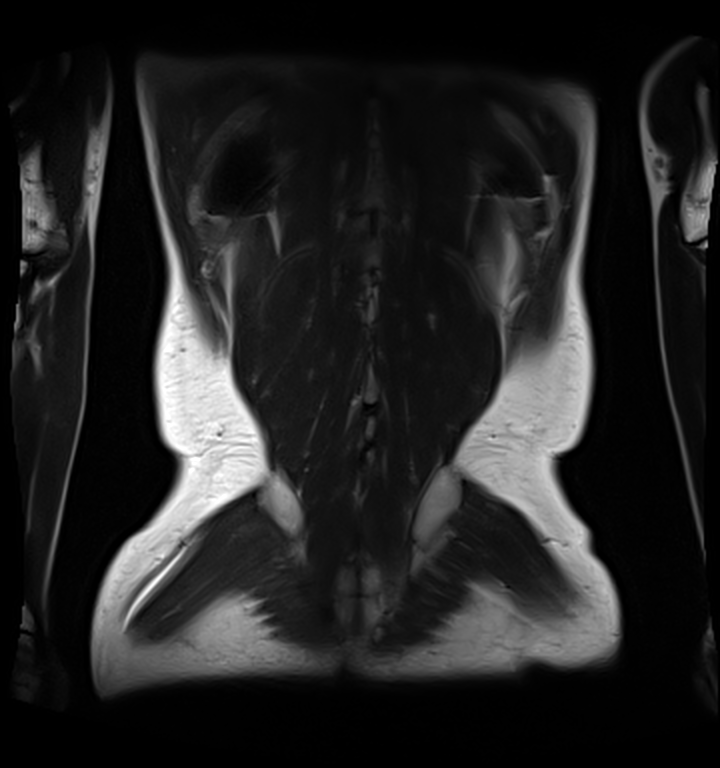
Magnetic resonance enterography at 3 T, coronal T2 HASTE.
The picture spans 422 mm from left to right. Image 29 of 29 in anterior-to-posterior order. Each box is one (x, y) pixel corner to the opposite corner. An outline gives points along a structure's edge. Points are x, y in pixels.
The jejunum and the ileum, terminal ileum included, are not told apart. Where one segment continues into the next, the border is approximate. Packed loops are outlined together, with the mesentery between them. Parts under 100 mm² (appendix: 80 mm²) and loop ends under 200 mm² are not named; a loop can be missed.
No stomach, small bowel, colon or rectum is identified on this slice.